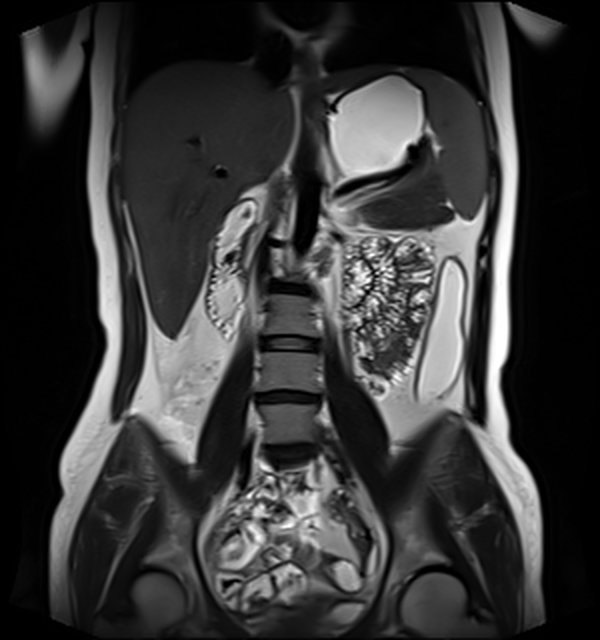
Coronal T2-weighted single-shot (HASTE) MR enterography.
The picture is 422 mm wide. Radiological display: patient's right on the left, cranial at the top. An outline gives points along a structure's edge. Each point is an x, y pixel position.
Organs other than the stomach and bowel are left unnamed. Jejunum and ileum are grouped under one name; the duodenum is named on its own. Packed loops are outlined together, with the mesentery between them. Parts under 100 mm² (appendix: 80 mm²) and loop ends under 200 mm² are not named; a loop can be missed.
Seen on this image: the stomach on the left side, the duodenum on the right side, the small bowel on both sides, the descending colon on the left side and the sigmoid colon.
The stomach is seen at outline 390,72 403,74 423,88 427,102 425,133 411,148 409,159 401,169 367,179 346,179 334,165 326,147 324,112 342,92.
The duodenum occupies outline 246,196 257,202 257,225 249,236 249,251 245,258 249,268 247,313 241,329 231,339 224,339 204,311 206,282 212,267 210,250 214,232 226,210.
The small bowel lies in 2 separate regions: outline 262,468 276,476 288,472 305,476 305,481 319,490 319,515 323,518 323,527 315,536 317,545 302,541 297,529 288,529 269,538 270,544 287,544 293,550 293,561 311,578 311,583 291,605 268,605 261,615 244,617 228,611 214,591 214,576 218,570 212,569 204,559 204,536 256,483; outline 372,234 415,236 433,248 433,297 417,340 413,371 383,399 370,395 362,383 362,370 352,359 340,315 344,250.
The descending colon is seen at outline 446,256 457,256 467,276 463,359 451,391 441,399 420,403 414,397 416,364 432,315 440,264.
Sigmoid colon: outline 278,534 295,536 302,542 311,542 320,550 339,554 349,560 363,576 361,591 338,591 321,579 308,577 294,559 294,550 287,543 274,543.